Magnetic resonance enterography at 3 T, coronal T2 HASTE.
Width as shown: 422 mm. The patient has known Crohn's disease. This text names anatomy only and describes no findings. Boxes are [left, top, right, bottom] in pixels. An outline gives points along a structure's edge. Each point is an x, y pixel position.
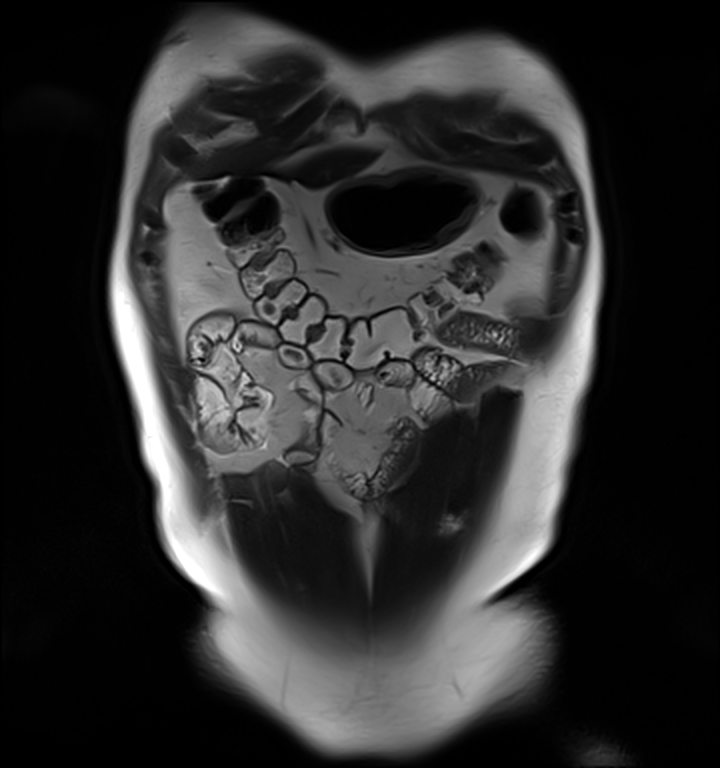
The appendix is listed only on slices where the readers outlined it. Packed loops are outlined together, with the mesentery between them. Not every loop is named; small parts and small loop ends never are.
This slice shows the stomach, the small intestine (jejunum and ileum) on both sides of the midline and the transverse colon on both sides of the midline.
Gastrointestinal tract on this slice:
- Stomach: box [324, 168, 479, 257]
- Small intestine (jejunum and ileum): outline 516,294 537,298 545,306 541,317 521,322 517,357 508,359 507,371 480,387 473,399 456,403 445,415 434,419 421,432 395,481 375,499 360,501 352,497 340,478 356,470 373,472 390,447 392,424 414,415 403,387 378,383 369,405 362,405 351,389 334,393 327,405 341,420 341,427 325,440 309,475 292,475 276,462 304,431 306,404 292,387 296,372 286,369 273,349 250,347 241,356 243,367 275,396 273,405 263,414 265,447 242,447 222,455 206,447 198,435 192,391 194,372 186,357 186,332 198,316 210,310 231,310 240,318 251,318 255,312 286,342 305,348 312,358 339,360 350,370 367,370 385,366 388,360 399,360 421,348 424,342 439,346 464,364 505,360 481,349 442,345 426,336 446,325 452,304 460,310 507,322 508,304, excluding the area inside outline 224,382 226,384 229,384 233,388 233,391 235,392 235,395 233,396 233,399 231,397 228,397 228,394 226,393 226,388 224,387
- Transverse colon: outline 236,172 257,174 277,196 281,227 285,230 283,245 297,262 297,277 327,302 332,314 371,316 394,306 405,306 412,294 442,273 454,254 469,250 482,240 493,242 503,252 501,271 481,299 458,297 451,304 445,325 428,333 421,347 399,359 388,359 379,367 350,369 339,359 312,357 305,347 286,341 250,309 248,294 240,285 226,248 192,195 194,184; box [498, 184, 545, 241]